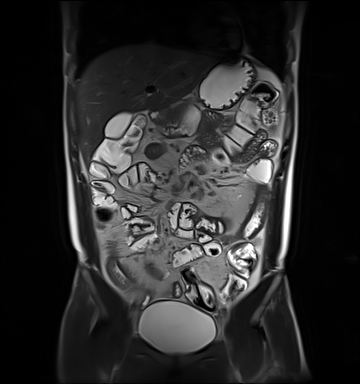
Coronal T2-weighted single-shot (HASTE) MR enterography.
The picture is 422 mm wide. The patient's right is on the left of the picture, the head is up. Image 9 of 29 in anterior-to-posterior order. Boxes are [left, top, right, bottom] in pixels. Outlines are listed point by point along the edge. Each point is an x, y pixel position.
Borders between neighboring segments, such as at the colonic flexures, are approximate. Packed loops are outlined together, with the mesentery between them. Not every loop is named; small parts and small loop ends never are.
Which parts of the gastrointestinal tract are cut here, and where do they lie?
The stomach lies in 3 separate regions: box [148, 108, 160, 121]; outline 184,103 193,103 201,109 201,119 196,131 186,137 165,137 162,133 163,129 167,124 175,124 181,119; box [198, 56, 257, 110].
The jejunum/ileum appears in 7 parts: outline 91,160 106,164 114,172 123,172 138,162 147,163 154,171 156,174 155,181 140,183 131,189 123,188 114,179 112,181 115,185 113,197 119,204 131,203 139,206 140,211 137,214 148,216 157,225 159,242 155,249 147,249 141,253 132,252 125,241 128,230 122,224 123,219 119,210 97,207 92,203 87,171; outline 108,241 112,241 114,243 115,253 118,260 132,279 129,285 124,289 117,287 111,281 106,271 105,263 109,255; box [144, 143, 165, 160]; outline 147,264 152,264 158,269 163,274 162,278 157,279 149,274 145,268; outline 260,128 265,130 268,136 277,142 277,149 271,158 273,172 268,183 271,194 266,205 262,228 248,241 239,242 232,246 225,246 222,252 216,257 204,255 190,262 189,265 183,265 180,269 173,267 171,264 172,253 193,241 179,238 170,232 167,218 169,206 177,201 191,202 206,215 230,220 231,228 225,234 234,234 253,202 254,184 244,175 243,164 229,162 235,159 244,150; box [170, 280, 185, 298]; outline 203,110 210,110 223,116 233,117 234,121 223,132 220,133 221,135 218,143 208,150 207,153 209,158 192,162 186,166 180,167 180,154 186,146 195,141 201,125.
The ascending colon is seen at box [95, 208, 111, 222].
Transverse colon, 2 separate parts: outline 139,113 145,115 147,122 139,146 132,154 131,164 123,171 114,171 106,163 93,160 93,153 100,142 105,137 120,138 133,116; outline 260,80 270,81 278,89 278,96 266,107 259,109 258,128 249,143 235,158 226,163 213,161 209,157 209,150 219,143 221,136 235,121 234,116 239,103.
The descending colon appears in 2 parts: outline 247,242 253,244 257,255 256,265 248,279 248,288 243,290 232,301 223,306 219,298 220,289 233,269 227,260 226,252 236,244; outline 279,95 278,109 280,120 275,131 270,133 260,124 260,109 266,108.
The sigmoid colon is seen at outline 185,265 194,267 197,276 209,284 214,290 217,303 213,312 207,311 187,300 186,288 180,277 180,270.